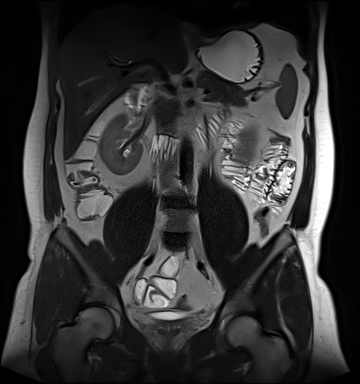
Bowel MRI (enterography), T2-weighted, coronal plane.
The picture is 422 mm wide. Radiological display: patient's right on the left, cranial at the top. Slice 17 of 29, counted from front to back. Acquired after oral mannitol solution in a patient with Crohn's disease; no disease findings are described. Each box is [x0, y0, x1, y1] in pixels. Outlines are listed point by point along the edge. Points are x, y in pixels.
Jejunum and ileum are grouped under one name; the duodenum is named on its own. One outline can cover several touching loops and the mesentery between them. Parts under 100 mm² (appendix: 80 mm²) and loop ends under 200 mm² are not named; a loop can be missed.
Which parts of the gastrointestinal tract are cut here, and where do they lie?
The stomach lies at box [195, 29, 264, 83].
The duodenum appears in 3 parts: box [123, 82, 151, 114]; box [149, 132, 180, 161]; box [209, 116, 221, 133].
The small intestine lies in 2 separate regions: box [133, 255, 179, 310]; outline 224,114 226,121 240,121 243,125 237,136 237,143 232,150 239,160 251,166 255,166 261,159 262,152 270,143 281,143 288,148 288,155 295,162 295,172 292,189 278,213 272,212 267,202 260,202 254,192 237,189 221,173 221,161 225,154 221,148 221,138 227,130 222,124 217,132 224,120.
The ascending colon is seen at outline 97,119 101,119 104,122 104,128 98,141 94,168 98,172 100,184 112,195 113,200 103,215 92,220 81,220 75,215 77,192 67,181 68,175 65,165 72,158 83,137.
Descending colon, 2 separate parts: box [254, 206, 269, 227]; outline 270,129 276,132 278,134 282,134 285,137 288,137 289,138 289,143 287,143 285,141 274,141 272,143 271,143 269,140 270,137 272,138 278,138 279,137 274,133 271,132.
The sigmoid colon lies at box [176, 294, 191, 311].